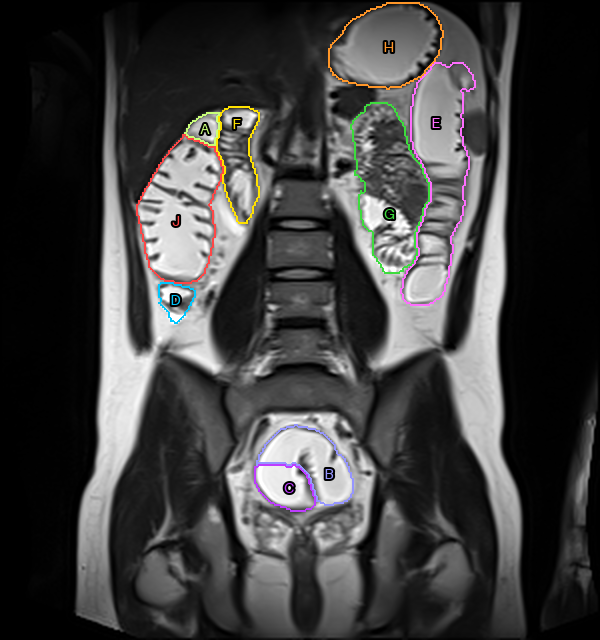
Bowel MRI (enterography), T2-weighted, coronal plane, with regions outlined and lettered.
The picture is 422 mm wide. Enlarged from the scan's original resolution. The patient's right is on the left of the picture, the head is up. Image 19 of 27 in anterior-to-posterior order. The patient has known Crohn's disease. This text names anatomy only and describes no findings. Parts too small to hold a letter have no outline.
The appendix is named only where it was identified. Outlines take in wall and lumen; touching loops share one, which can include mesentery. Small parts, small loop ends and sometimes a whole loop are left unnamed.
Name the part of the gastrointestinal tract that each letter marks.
A: transverse colon
B: sigmoid colon
C: rectum
D: cecum
E: descending colon
F: duodenum
G: small intestine
H: stomach
J: ascending colon